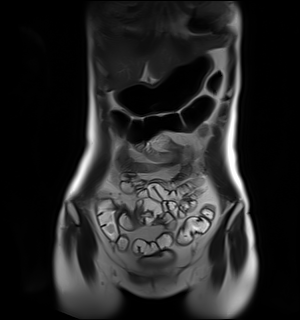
Bowel MRI (enterography), T2-weighted, coronal plane.
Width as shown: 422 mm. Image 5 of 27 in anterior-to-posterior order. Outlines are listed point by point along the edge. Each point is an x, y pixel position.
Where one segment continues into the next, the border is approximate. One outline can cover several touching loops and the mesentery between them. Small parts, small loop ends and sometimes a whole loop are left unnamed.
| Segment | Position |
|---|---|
| stomach | outline (201, 53) (207, 53) (211, 56) (213, 60) (213, 68) (205, 78) (201, 90) (179, 109) (175, 111) (150, 113) (143, 116) (138, 116) (119, 105) (114, 99) (114, 92) (118, 89) (135, 83) (154, 85) (175, 66) (186, 62) |
| jejunum/ileum | outline (169, 139) (180, 146) (191, 148) (194, 157) (191, 163) (193, 166) (199, 162) (203, 164) (204, 170) (200, 175) (203, 179) (203, 182) (198, 187) (202, 192) (196, 199) (197, 204) (194, 209) (188, 212) (183, 218) (177, 220) (176, 227) (172, 232) (173, 242) (170, 246) (159, 250) (151, 255) (135, 254) (131, 249) (132, 243) (135, 239) (141, 238) (146, 241) (153, 241) (161, 233) (167, 230) (161, 224) (142, 225) (131, 231) (120, 227) (120, 233) (126, 235) (129, 240) (127, 249) (120, 251) (116, 245) (119, 239) (119, 227) (117, 223) (118, 208) (116, 204) (125, 204) (130, 211) (133, 211) (135, 203) (139, 198) (135, 193) (124, 193) (120, 189) (118, 183) (113, 182) (113, 175) (119, 174) (116, 163) (117, 156) (123, 147) (126, 147) (127, 154) (135, 162) (160, 163) (160, 161) (153, 161) (149, 159) (142, 152) (136, 150) (133, 147) (133, 144) (148, 141) (151, 147) (156, 151) (169, 152) (166, 148) (166, 144), not counting the area inside outline (177, 164) (180, 165) (179, 171) (169, 180) (164, 180) (157, 177) (147, 180) (139, 176) (139, 174) (153, 173) (164, 167) (171, 167) |
| cecum | outline (117, 210) (116, 223) (118, 227) (118, 239) (116, 244) (102, 232) (98, 225) (95, 213) (112, 212) |
| ascending colon | outline (106, 197) (112, 199) (117, 209) (112, 211) (95, 212) (95, 205) (98, 200) |
| transverse colon | outline (204, 94) (209, 95) (215, 100) (215, 106) (209, 117) (203, 121) (192, 132) (164, 131) (146, 141) (132, 143) (124, 137) (116, 134) (112, 129) (110, 112) (114, 109) (123, 112) (132, 119) (162, 116) (179, 113) (196, 98); outline (218, 70) (220, 70) (222, 73) (222, 81) (218, 92) (213, 94) (207, 89) (206, 85) (208, 79) |
| sigmoid colon | outline (206, 204) (213, 205) (215, 212) (210, 227) (203, 234) (196, 234) (189, 244) (179, 245) (176, 242) (178, 229) (188, 217) (198, 216) (201, 208) |